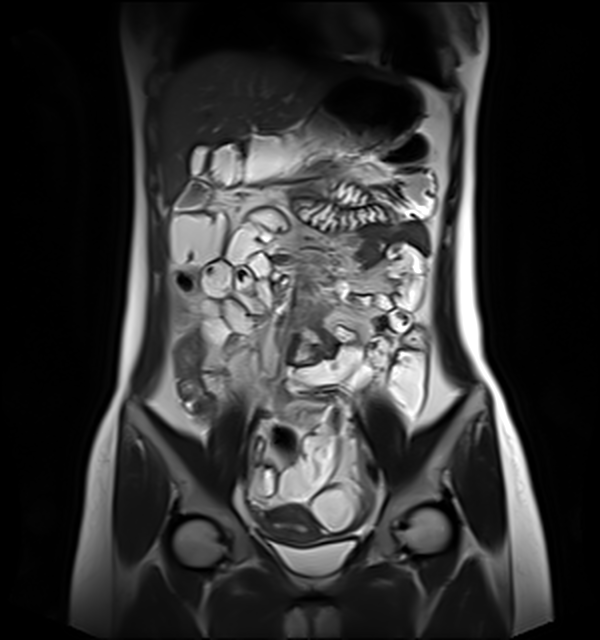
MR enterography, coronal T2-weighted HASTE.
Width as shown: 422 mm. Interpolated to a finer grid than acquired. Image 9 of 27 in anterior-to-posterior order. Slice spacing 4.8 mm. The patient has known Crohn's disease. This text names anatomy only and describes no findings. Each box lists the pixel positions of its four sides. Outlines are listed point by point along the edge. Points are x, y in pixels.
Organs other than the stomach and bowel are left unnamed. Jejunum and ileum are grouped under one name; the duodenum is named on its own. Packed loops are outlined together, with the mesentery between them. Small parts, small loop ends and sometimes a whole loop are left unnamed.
This slice shows the stomach on both sides, the small intestine on both sides, the appendix on the right side, the ascending colon on the right side, the transverse colon on both sides, the descending colon on the left side and the sigmoid colon.
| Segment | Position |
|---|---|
| stomach | outline (356, 72) (379, 72) (401, 78) (415, 84) (423, 94) (425, 117) (415, 133) (395, 151) (345, 171) (301, 181) (268, 183) (263, 187) (220, 187) (208, 177) (206, 160) (210, 150) (226, 142) (235, 142) (244, 134) (281, 134) (293, 130) (334, 84) |
| small intestine | outline (260, 206) (279, 208) (291, 222) (289, 231) (276, 235) (273, 242) (289, 256) (281, 271) (291, 278) (291, 295) (281, 313) (270, 311) (243, 341) (227, 347) (208, 343) (205, 339) (201, 342) (203, 361) (199, 377) (205, 391) (215, 396) (217, 409) (205, 419) (196, 419) (180, 403) (178, 388) (174, 385) (172, 356) (184, 336) (198, 331) (202, 319) (202, 304) (206, 296) (198, 281) (200, 270) (222, 259) (222, 250) (242, 218); outline (330, 174) (355, 180) (366, 188) (393, 188) (425, 222) (431, 236) (431, 255) (425, 260) (427, 273) (423, 301) (413, 314) (413, 323) (403, 330) (399, 338) (401, 345) (391, 356) (389, 365) (367, 387) (351, 394) (353, 417) (341, 430) (341, 451) (335, 473) (301, 501) (286, 501) (274, 495) (265, 505) (252, 505) (246, 499) (246, 486) (254, 469) (254, 440) (258, 436) (265, 440) (262, 462) (273, 464) (280, 472) (289, 468) (292, 456) (300, 447) (300, 438) (306, 433) (306, 428) (294, 421) (294, 414) (300, 408) (318, 405) (307, 399) (288, 399) (282, 389) (292, 336) (299, 334) (308, 342) (319, 342) (320, 328) (331, 332) (336, 324) (343, 324) (355, 330) (365, 344) (372, 333) (372, 318) (380, 312) (375, 307) (360, 309) (340, 303) (332, 293) (332, 286) (338, 280) (345, 280) (354, 292) (362, 294) (392, 291) (392, 284) (384, 275) (385, 261) (369, 269) (362, 269) (354, 261) (352, 254) (356, 248) (348, 245) (351, 233) (326, 235) (298, 221) (290, 213) (290, 188) (302, 180) |
| appendix | outline (226, 366) (229, 368) (229, 371) (231, 372) (231, 383) (233, 384) (233, 393) (235, 394) (236, 398) (239, 398) (241, 400) (241, 407) (239, 409) (230, 401) (230, 396) (228, 395) (228, 386) (226, 385) (226, 374) (224, 373) (224, 368) |
| ascending colon | box left=174, top=270, right=199, bottom=293 |
| transverse colon | box left=168, top=178, right=231, bottom=265; outline (416, 132) (423, 134) (429, 142) (429, 151) (423, 161) (402, 165) (384, 163) (380, 159) (395, 152); outline (416, 168) (427, 168) (430, 172) (437, 170) (439, 174) (435, 211) (427, 219) (422, 219) (412, 209) (412, 204) (394, 187) (394, 176) (402, 170) |
| descending colon | box left=386, top=322, right=429, bottom=419 |
| sigmoid colon | box left=266, top=422, right=299, bottom=457; box left=310, top=478, right=361, bottom=533 |